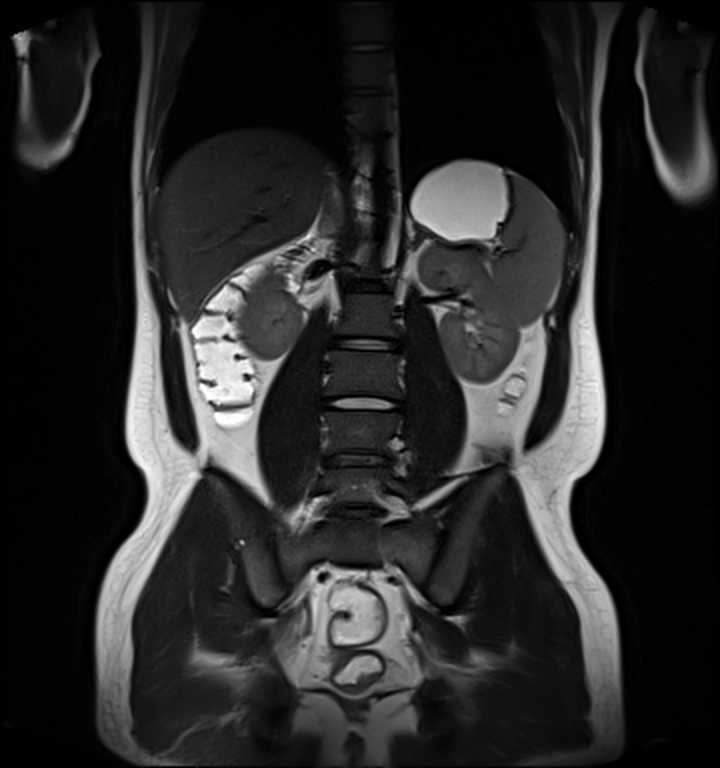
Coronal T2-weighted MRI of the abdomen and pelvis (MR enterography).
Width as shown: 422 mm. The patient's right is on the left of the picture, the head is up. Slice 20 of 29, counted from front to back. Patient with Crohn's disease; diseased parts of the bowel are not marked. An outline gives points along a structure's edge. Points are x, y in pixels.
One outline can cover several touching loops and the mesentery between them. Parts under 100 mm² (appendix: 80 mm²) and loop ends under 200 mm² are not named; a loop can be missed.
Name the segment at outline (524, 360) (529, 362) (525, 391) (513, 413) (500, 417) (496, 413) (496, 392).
Descending colon.
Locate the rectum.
Outline (378, 598) (383, 598) (387, 608) (387, 629) (369, 647) (379, 650) (385, 658) (385, 673) (361, 691) (342, 691) (328, 681) (332, 669) (332, 648) (326, 639) (328, 620) (334, 612) (351, 612).
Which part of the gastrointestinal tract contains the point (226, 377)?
Ascending colon.
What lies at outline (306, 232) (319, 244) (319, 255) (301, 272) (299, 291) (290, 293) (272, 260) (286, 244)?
Duodenum.
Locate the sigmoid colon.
Outline (338, 580) (359, 580) (377, 590) (381, 597) (351, 611) (334, 611) (328, 605) (328, 592).
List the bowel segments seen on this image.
Seen on this image: the stomach to the left of the midline, the duodenum to the right of the midline, the ascending colon to the right of the midline, the descending colon to the left of the midline, the sigmoid colon and the rectum.